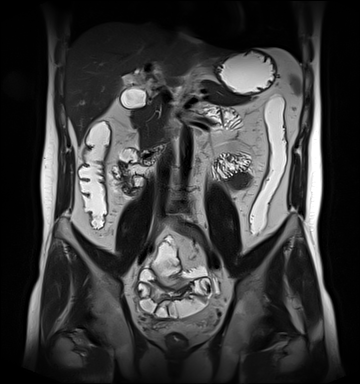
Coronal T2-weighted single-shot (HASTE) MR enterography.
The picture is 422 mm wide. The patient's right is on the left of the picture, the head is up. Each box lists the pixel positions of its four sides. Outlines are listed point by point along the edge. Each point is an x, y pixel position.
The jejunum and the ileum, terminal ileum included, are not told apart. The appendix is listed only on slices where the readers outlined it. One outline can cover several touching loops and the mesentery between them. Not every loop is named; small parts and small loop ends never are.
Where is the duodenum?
Box left=119, top=85, right=148, bottom=109; outline (162, 142) (166, 142) (168, 144) (156, 163) (150, 166) (143, 165) (140, 162) (139, 152); box left=203, top=103, right=222, bottom=124.
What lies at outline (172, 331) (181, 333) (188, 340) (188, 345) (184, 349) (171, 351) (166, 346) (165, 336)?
Rectum.
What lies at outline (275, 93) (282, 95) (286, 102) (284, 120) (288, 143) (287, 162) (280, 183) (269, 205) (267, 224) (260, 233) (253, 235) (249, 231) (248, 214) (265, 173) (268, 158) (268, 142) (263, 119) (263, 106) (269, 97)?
Descending colon.
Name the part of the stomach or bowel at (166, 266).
Sigmoid colon.
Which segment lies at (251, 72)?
Stomach.
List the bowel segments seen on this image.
The slice passes through the stomach on the left side, the duodenum on both sides, the small intestine (jejunum and ileum) on both sides, the ascending colon on the right side, the transverse colon on the right side, the descending colon on the left side, the sigmoid colon and the rectum.